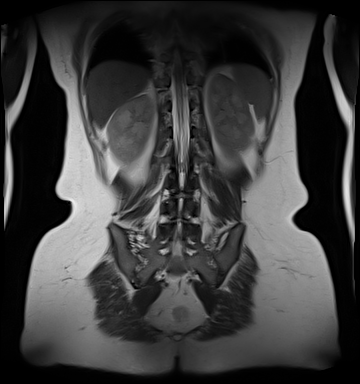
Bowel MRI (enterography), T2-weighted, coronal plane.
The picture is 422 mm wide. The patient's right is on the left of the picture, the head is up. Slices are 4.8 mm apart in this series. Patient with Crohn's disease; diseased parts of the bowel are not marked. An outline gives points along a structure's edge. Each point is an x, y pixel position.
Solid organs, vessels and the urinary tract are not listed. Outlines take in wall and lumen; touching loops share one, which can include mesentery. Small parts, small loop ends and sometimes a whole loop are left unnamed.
Seen on this image: the rectum.
Stomach and bowel:
- Rectum: outline 177,306 185,306 189,310 189,315 182,321 179,321 173,317 172,309 174,309